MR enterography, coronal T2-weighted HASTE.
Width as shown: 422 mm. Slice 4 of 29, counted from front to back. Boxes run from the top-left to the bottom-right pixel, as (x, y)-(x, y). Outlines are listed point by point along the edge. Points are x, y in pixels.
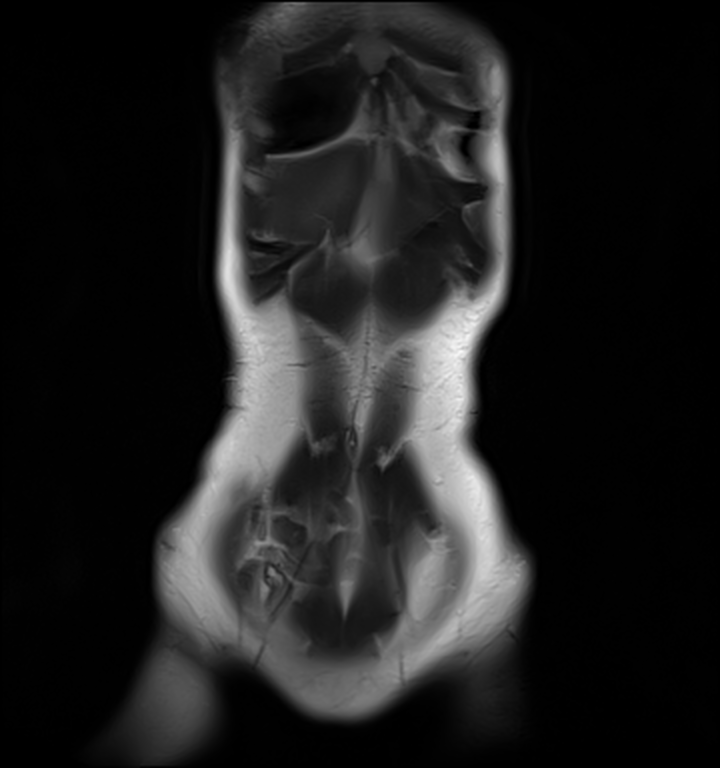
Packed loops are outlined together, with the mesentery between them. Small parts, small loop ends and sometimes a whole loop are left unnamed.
This slice shows the jejunum/ileum to the right of the midline.
The jejunum/ileum lies in 2 separate regions: box (264, 562)-(293, 615); box (274, 518)-(305, 547).